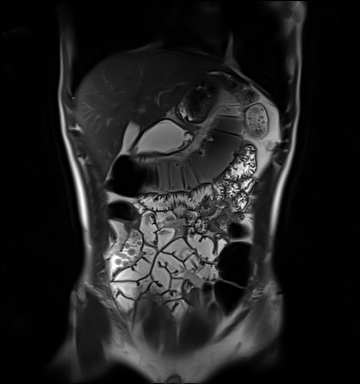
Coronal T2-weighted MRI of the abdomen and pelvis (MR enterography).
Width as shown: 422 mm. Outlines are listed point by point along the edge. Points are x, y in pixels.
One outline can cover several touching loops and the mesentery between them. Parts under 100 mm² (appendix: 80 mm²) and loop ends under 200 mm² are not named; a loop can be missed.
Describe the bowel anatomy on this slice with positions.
Seen on this image: the stomach on both sides, the small intestine on both sides, the transverse colon on both sides and the descending colon on the left side.
The stomach lies at outline (219, 72) (229, 77) (230, 80) (226, 88) (219, 91) (216, 103) (207, 117) (200, 123) (188, 126) (194, 134) (194, 138) (184, 149) (169, 155) (141, 157) (131, 154) (131, 145) (138, 134) (146, 127) (163, 118) (170, 118) (180, 123) (175, 115) (174, 108) (183, 94) (205, 75).
The small intestine appears in 2 parts: outline (244, 142) (253, 144) (257, 150) (257, 168) (254, 174) (255, 183) (251, 191) (251, 210) (246, 213) (240, 221) (233, 220) (227, 225) (228, 242) (220, 251) (215, 263) (218, 278) (214, 281) (207, 281) (191, 271) (185, 272) (184, 277) (199, 290) (199, 301) (197, 304) (188, 307) (184, 317) (180, 321) (172, 318) (158, 297) (156, 299) (150, 297) (146, 299) (143, 311) (139, 316) (135, 316) (132, 312) (129, 314) (121, 313) (109, 289) (107, 258) (120, 250) (128, 233) (122, 222) (107, 218) (106, 206) (116, 200) (131, 203) (148, 193) (189, 192) (201, 185) (212, 183) (219, 179) (235, 160), excluding the area inside outline (177, 220) (183, 220) (184, 222) (182, 231) (178, 230) (173, 225) and outline (208, 232) (210, 232) (211, 233) (212, 233) (213, 234) (213, 235) (212, 236) (210, 236) (209, 235) (207, 235) (206, 234) (206, 233) (207, 233); outline (108, 225) (113, 228) (116, 234) (116, 239) (112, 246) (109, 246) (107, 241).
Transverse colon: outline (239, 78) (244, 80) (245, 83) (258, 94) (258, 98) (254, 103) (241, 106) (242, 109) (239, 116) (244, 125) (241, 147) (234, 160) (215, 180) (200, 184) (190, 190) (164, 193) (148, 192) (138, 197) (122, 196) (105, 188) (111, 167) (120, 155) (128, 155) (135, 161) (141, 162) (163, 158) (172, 158) (178, 161) (184, 160) (191, 152) (199, 147) (202, 140) (207, 135) (220, 107) (227, 102) (236, 100) (235, 96) (226, 89) (231, 80).
Descending colon, 3 separate parts: outline (236, 241) (246, 242) (251, 245) (253, 269) (239, 304) (230, 315) (225, 315) (215, 297) (214, 288) (212, 287) (217, 281) (223, 279) (217, 267) (220, 254) (228, 244); outline (233, 221) (239, 222) (247, 227) (248, 234) (245, 237) (233, 239) (228, 235) (228, 225); outline (256, 102) (261, 103) (265, 107) (269, 119) (268, 132) (261, 138) (251, 136) (247, 132) (243, 120) (244, 109).